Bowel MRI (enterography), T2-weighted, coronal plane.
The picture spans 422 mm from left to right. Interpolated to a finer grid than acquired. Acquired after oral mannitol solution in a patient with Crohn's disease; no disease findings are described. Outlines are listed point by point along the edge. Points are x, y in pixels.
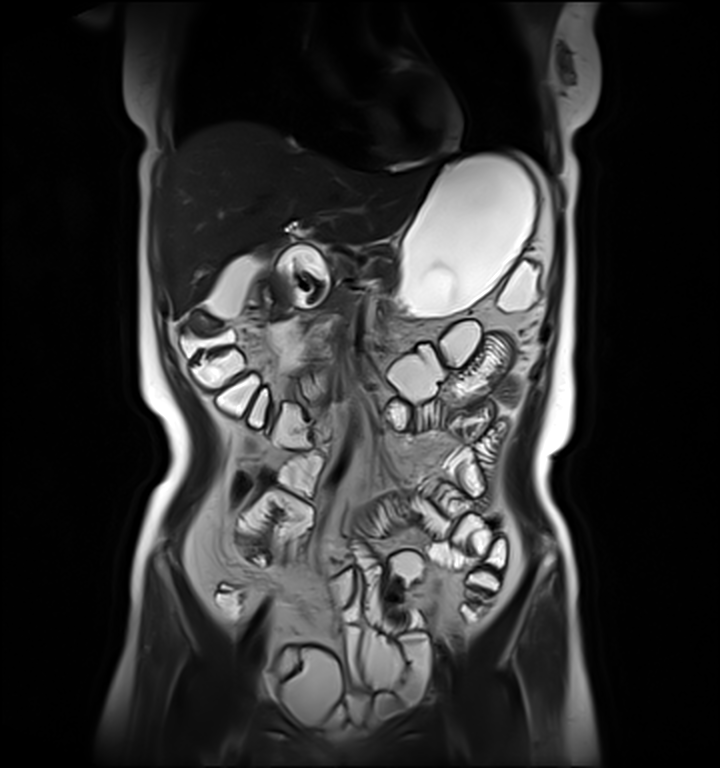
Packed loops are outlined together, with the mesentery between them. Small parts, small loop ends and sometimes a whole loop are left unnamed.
The slice passes through the stomach on both sides, the duodenum, the jejunum/ileum on both sides, the cecum on the right side, the transverse colon on both sides, the descending colon on the left side and the sigmoid colon.
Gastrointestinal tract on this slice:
- Stomach: outline 272,270 287,288 294,314 303,314 306,322 322,314 343,318 343,331 333,334 331,361 314,363 293,375 278,373 276,358 268,349 268,320 260,309 260,294 256,291 258,280; outline 482,150 507,150 525,160 537,174 543,194 543,215 537,233 523,257 473,311 431,321 402,321 384,305 396,279 400,236 440,166
- Duodenum: outline 296,242 315,244 335,272 331,293 313,313 300,313 294,309 296,304 282,276 274,273 276,254; outline 328,362 335,366 335,397 319,415 314,415 290,399 290,382 310,366; outline 378,304 385,306 387,321 391,324 389,337 385,340 389,344 389,353 381,357 374,355 378,342 372,343 376,339 374,308
- Jejunum/ileum: outline 232,576 253,593 249,596 245,615 233,623 226,623 210,611 210,602 216,582 231,580; outline 330,440 329,451 313,482 317,523 307,534 307,557 291,567 268,567 244,559 234,549 232,530 262,472 283,464 286,454 309,452; outline 488,330 517,336 521,351 509,369 517,372 527,386 525,397 513,409 495,402 497,417 505,414 509,427 491,466 489,499 493,507 485,518 491,536 489,543 483,557 461,573 442,569 426,557 432,536 421,527 396,529 373,544 376,550 387,550 377,578 379,611 388,622 403,618 414,608 419,612 431,632 433,679 417,705 384,719 365,741 332,743 294,717 289,707 272,699 264,685 266,668 278,648 290,642 315,642 335,652 344,663 346,640 334,615 330,576 354,563 350,542 356,514 390,490 411,488 458,445 447,431 419,437 392,433 384,425 380,408 392,396 403,396 420,408 433,402 442,380 468,361 488,337
- Cecum: outline 236,468 251,472 255,479 245,499 228,513 228,484 230,474
- Transverse colon: outline 198,306 235,324 235,339 247,365 265,376 271,401 279,404 283,396 301,404 316,426 329,426 331,439 327,443 309,451 284,451 279,445 272,445 263,433 250,431 243,421 218,415 214,400 188,377 186,358 176,347 174,318; outline 460,318 481,320 485,335 467,361 441,380 433,401 420,407 388,387 384,372 392,358 407,352 422,338 435,340 440,330; outline 530,256 543,266 543,299 523,315 502,315 494,305 496,294 514,264
- Descending colon: outline 494,514 501,516 501,529 509,532 509,559 505,573 500,573 495,567 476,565 484,557 492,539 486,518
- Sigmoid colon: outline 400,548 415,548 425,554 427,579 405,594 411,611 390,621 378,603 378,580 384,560; outline 474,566 495,568 503,576 503,589 479,619 464,625 456,613 464,597 462,576